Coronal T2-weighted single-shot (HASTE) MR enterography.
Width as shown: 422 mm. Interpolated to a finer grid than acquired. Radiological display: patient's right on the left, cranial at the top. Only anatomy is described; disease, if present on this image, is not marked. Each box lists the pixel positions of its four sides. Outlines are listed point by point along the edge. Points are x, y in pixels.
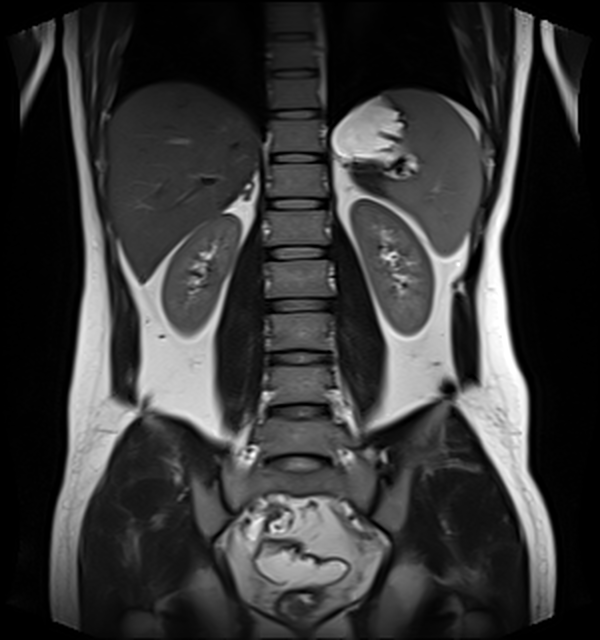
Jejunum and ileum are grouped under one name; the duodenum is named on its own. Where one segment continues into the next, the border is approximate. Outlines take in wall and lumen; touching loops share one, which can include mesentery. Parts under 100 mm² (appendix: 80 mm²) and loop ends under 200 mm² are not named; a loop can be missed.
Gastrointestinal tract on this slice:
- Stomach: box left=330, top=96, right=407, bottom=161
- Small bowel: box left=242, top=504, right=293, bottom=543
- Sigmoid colon: box left=252, top=538, right=351, bottom=587
- Rectum: box left=274, top=588, right=323, bottom=623